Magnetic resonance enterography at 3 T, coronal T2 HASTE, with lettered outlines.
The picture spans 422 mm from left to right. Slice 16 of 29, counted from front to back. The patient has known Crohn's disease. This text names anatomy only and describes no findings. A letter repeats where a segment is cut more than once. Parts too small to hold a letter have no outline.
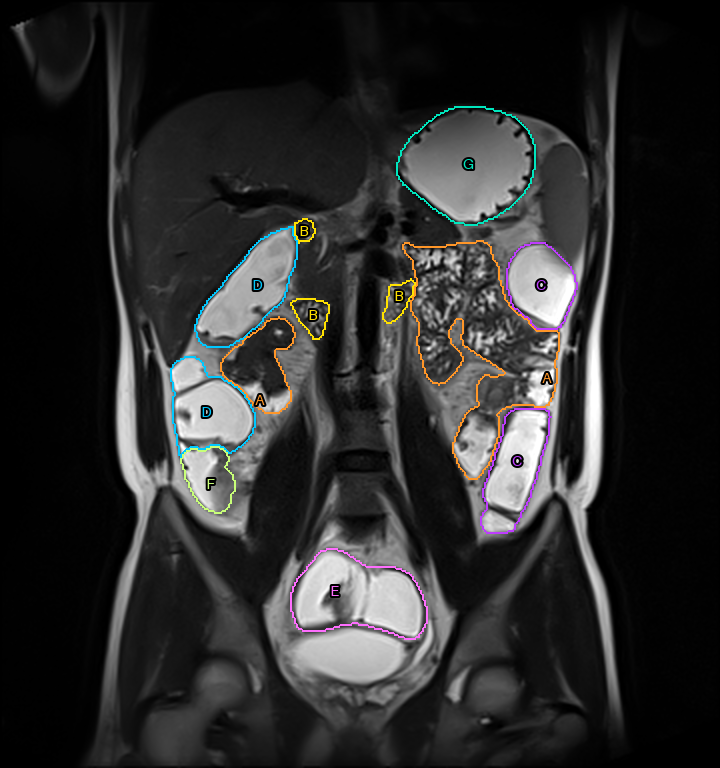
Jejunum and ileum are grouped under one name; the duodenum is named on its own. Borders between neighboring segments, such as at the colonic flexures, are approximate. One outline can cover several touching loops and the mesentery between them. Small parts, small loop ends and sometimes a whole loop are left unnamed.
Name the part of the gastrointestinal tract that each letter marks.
A: small intestine (jejunum and ileum)
B: duodenum
C: descending colon
D: ascending colon
E: sigmoid colon
F: cecum
G: stomach